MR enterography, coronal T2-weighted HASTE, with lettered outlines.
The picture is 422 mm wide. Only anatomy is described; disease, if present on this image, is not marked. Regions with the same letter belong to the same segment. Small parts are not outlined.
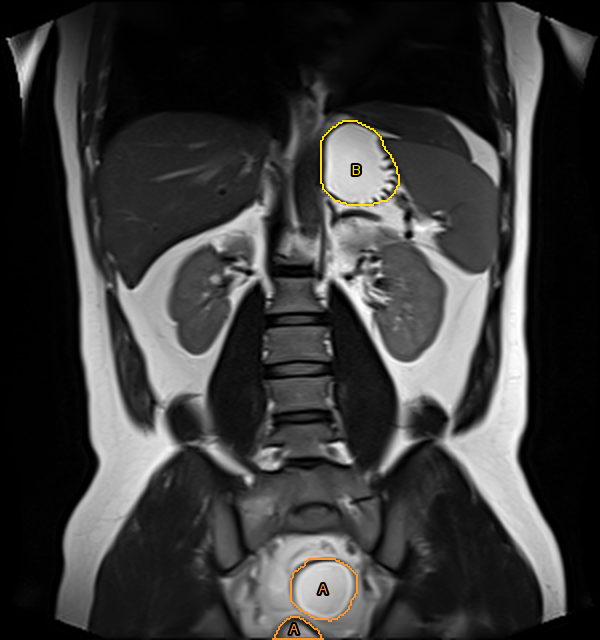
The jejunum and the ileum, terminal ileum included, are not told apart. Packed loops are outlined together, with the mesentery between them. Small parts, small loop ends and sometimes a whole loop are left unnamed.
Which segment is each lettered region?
A: rectum
B: stomach